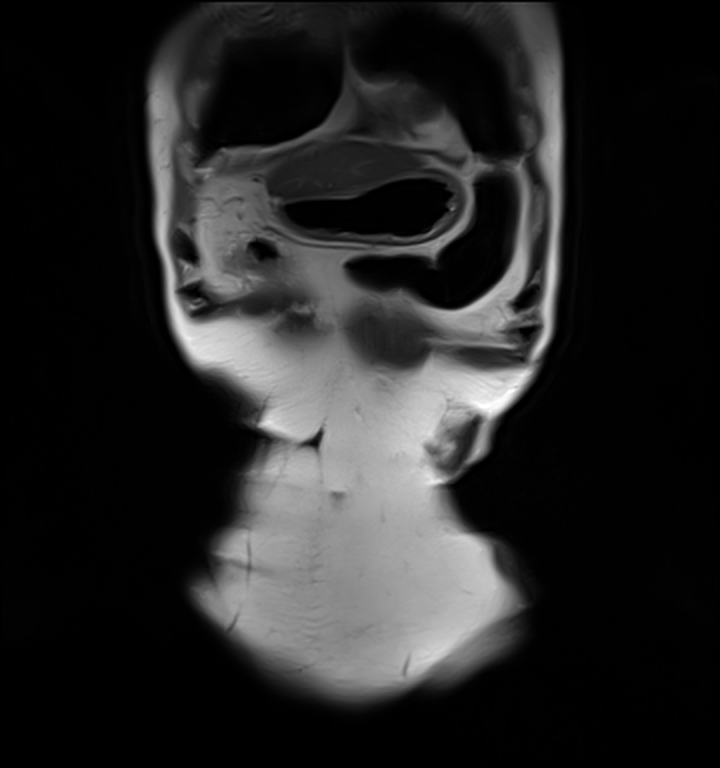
Coronal T2-weighted MRI of the abdomen and pelvis (MR enterography).
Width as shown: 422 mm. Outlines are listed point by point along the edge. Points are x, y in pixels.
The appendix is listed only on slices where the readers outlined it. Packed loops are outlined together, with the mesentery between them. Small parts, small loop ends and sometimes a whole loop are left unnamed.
The stomach is seen at outline (422, 168) (449, 172) (465, 188) (465, 207) (457, 223) (427, 243) (378, 245) (306, 239) (276, 221) (274, 208) (280, 202) (298, 196) (351, 194) (386, 176).
The transverse colon lies in 2 separate regions: outline (256, 238) (273, 242) (279, 255) (269, 261) (252, 259) (244, 251) (244, 246); outline (488, 168) (505, 168) (517, 178) (521, 227) (509, 271) (485, 297) (463, 309) (442, 309) (422, 303) (409, 291) (376, 293) (346, 279) (342, 262) (352, 254) (425, 254) (433, 260) (438, 250) (470, 221) (474, 211) (472, 180) (478, 170).